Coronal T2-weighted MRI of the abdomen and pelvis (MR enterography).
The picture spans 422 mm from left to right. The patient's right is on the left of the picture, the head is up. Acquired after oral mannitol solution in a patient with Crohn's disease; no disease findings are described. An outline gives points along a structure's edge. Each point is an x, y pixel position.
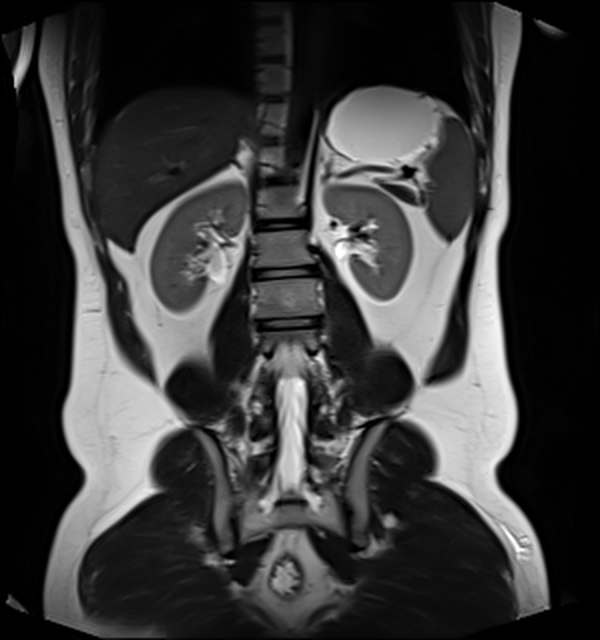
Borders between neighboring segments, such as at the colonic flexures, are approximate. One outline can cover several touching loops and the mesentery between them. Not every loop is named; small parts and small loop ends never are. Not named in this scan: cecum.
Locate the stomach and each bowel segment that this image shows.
Seen on this image: the stomach on the patient's left and the rectum.
The stomach lies at outline (376, 82) (413, 88) (437, 98) (443, 112) (437, 147) (415, 161) (397, 167) (362, 165) (330, 149) (322, 135) (330, 106) (348, 90).
The rectum occupies outline (284, 552) (291, 552) (303, 566) (303, 587) (299, 595) (289, 601) (278, 597) (268, 587) (270, 568).